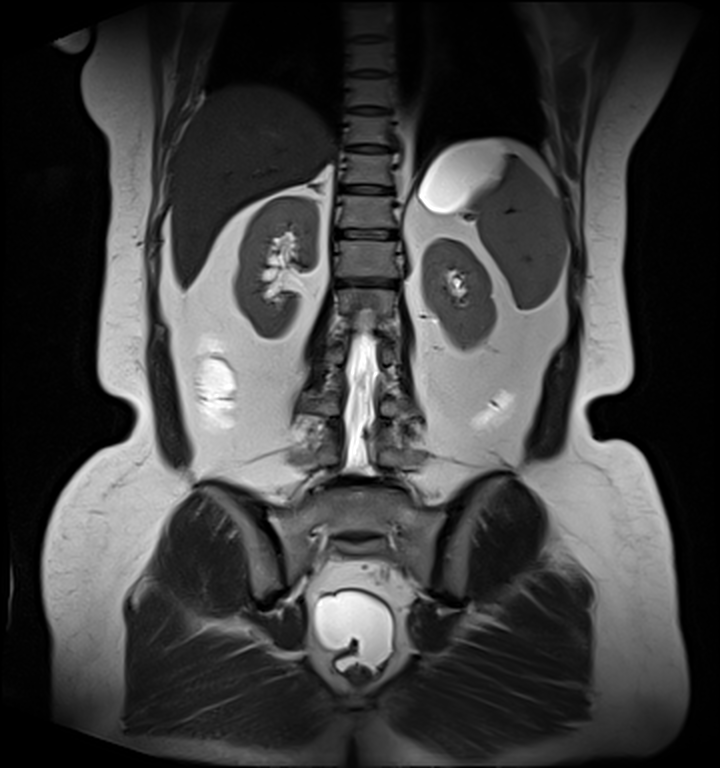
MR enterography, coronal T2-weighted HASTE.
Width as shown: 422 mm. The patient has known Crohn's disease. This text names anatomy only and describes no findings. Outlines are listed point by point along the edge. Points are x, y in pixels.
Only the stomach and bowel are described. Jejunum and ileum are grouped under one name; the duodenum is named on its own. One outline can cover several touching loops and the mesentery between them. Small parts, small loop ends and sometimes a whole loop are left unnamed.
This slice shows the stomach on the left side, the ascending colon on the right side, the descending colon on the left side, the sigmoid colon and the rectum.
{"stomach": "outline 468,136 499,136 507,142 503,179 487,197 455,217 432,215 416,199 418,182 442,148", "ascending colon": "outline 204,352 219,352 235,372 235,393 229,404 231,429 218,425 196,395 194,370", "descending colon": "outline 500,388 513,390 509,415 489,429 476,429 470,423 470,416 481,410", "sigmoid colon": "outline 354,586 387,600 391,611 375,629 352,639 343,651 332,653 316,641 312,608 320,594", "rectum": "outline 392,614 395,616 395,631 389,661 381,668 377,681 370,679 359,687 352,687 346,676 332,667 330,658 345,652 352,640 369,634"}